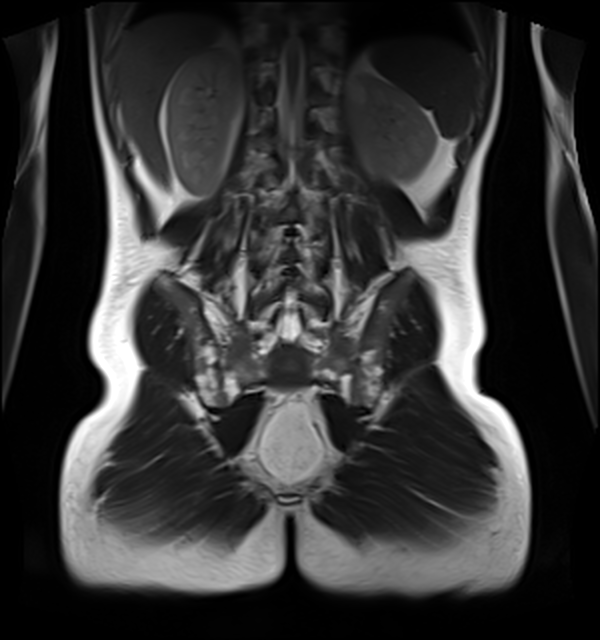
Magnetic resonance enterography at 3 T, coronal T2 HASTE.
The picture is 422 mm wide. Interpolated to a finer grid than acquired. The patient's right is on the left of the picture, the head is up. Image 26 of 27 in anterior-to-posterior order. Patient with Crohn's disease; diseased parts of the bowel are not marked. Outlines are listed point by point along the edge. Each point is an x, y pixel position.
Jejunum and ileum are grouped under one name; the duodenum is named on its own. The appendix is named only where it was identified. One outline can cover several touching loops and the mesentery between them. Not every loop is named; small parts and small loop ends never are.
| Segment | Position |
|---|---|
| rectum | outline 292,392 311,398 315,421 327,444 327,455 317,475 301,483 282,483 262,467 256,455 256,438 266,410 |